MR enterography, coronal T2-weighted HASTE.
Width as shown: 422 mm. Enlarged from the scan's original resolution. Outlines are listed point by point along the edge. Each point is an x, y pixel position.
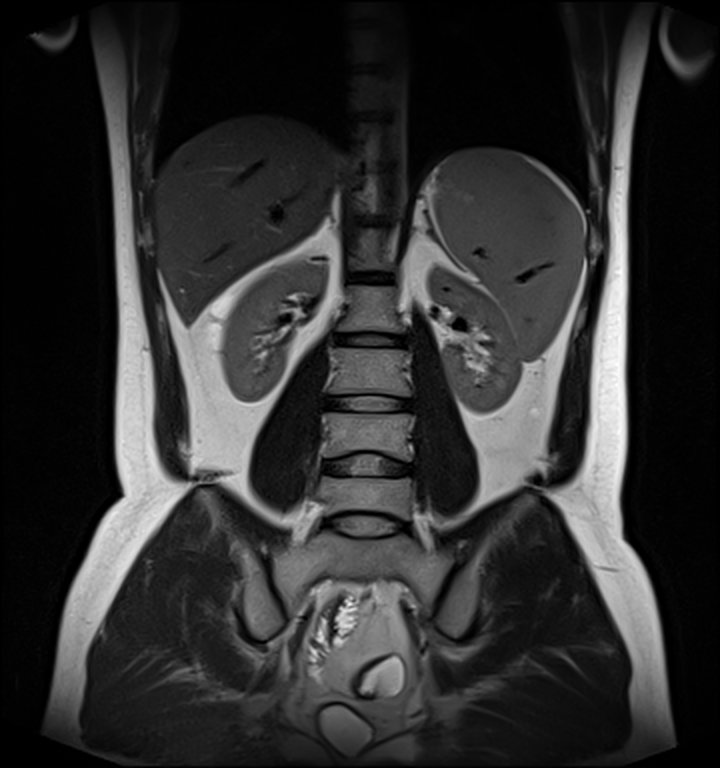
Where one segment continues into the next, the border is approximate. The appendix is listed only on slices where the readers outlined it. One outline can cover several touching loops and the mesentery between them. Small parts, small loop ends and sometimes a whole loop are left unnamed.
The small intestine lies at outline 340,592 353,592 361,598 359,619 347,641 327,652 321,666 323,681 318,683 306,671 308,638 316,616.
The ascending colon is seen at outline 222,298 231,298 233,305 221,334 221,347 214,349 208,333 208,310.
The sigmoid colon lies at outline 390,652 399,654 407,666 405,687 399,695 392,695 378,669 376,658.
The rectum lies in 2 separate regions: outline 328,700 343,700 373,722 375,743 359,757 344,759 336,755 316,735 314,710; outline 370,660 377,660 377,669 395,697 356,699 352,695 352,676.